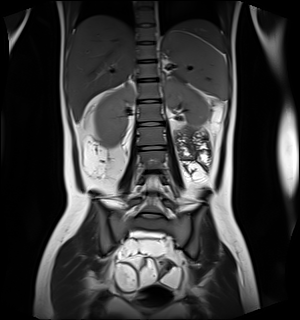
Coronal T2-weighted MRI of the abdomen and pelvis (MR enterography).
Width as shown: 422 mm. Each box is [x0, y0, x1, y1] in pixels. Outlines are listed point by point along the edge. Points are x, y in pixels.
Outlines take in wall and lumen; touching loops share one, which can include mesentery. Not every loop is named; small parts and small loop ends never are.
Seen on this image: the jejunum/ileum on both sides, the ascending colon on the right side, the descending colon on the left side, the sigmoid colon and the rectum.
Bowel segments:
- Jejunum/ileum: box [114, 238, 166, 293]; box [175, 128, 212, 182]
- Ascending colon: box [82, 135, 109, 178]
- Descending colon: box [209, 99, 223, 132]
- Sigmoid colon: box [158, 258, 185, 291]
- Rectum: box [134, 284, 173, 310]